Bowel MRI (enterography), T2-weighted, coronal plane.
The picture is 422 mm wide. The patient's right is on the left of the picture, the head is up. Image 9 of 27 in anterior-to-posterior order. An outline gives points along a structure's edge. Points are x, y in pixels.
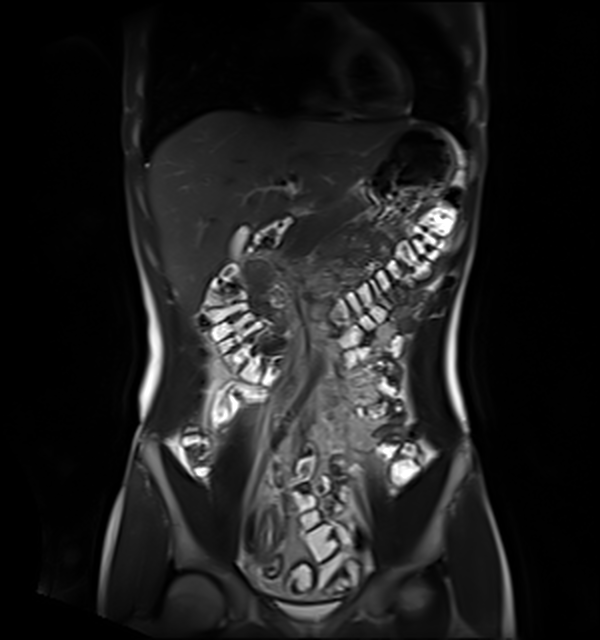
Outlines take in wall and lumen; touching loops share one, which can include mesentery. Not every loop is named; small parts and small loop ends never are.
The slice passes through the stomach on the left side, the duodenum, the small intestine on both sides, the ascending colon on the right side, the transverse colon on both sides and the sigmoid colon.
Stomach: outline (414, 124) (431, 126) (445, 136) (455, 154) (455, 173) (433, 197) (407, 217) (393, 225) (378, 225) (370, 219) (378, 211) (378, 206) (366, 195) (366, 182) (394, 140).
The duodenum occupies outline (282, 214) (291, 214) (293, 223) (279, 245) (275, 249) (260, 249) (246, 255) (244, 246) (254, 232) (262, 224).
Small intestine, 8 separate parts: outline (232, 376) (244, 384) (271, 390) (269, 397) (265, 403) (244, 405) (221, 433) (210, 433) (210, 404); outline (248, 262) (267, 264) (275, 272) (275, 279) (271, 283) (281, 284) (285, 288) (287, 307) (281, 318) (285, 335) (275, 317) (262, 315) (254, 309) (250, 301) (250, 290) (242, 273) (242, 268); outline (266, 508) (273, 508) (277, 512) (275, 541) (269, 554) (270, 560) (274, 556) (283, 558) (283, 571) (277, 583) (264, 581) (258, 575) (258, 566) (254, 561) (254, 554) (260, 551) (260, 516); outline (298, 560) (315, 562) (313, 573) (317, 589) (301, 595) (292, 593) (282, 581) (286, 572); outline (310, 450) (317, 454) (317, 467) (311, 480) (314, 486) (322, 474) (328, 473) (328, 462) (334, 454) (341, 452) (350, 462) (357, 462) (359, 467) (347, 480) (349, 491) (345, 509) (335, 518) (339, 521) (324, 521) (311, 529) (304, 529) (300, 537) (298, 512) (290, 501) (290, 486) (294, 481) (292, 466); outline (356, 224) (363, 226) (366, 232) (385, 232) (396, 240) (401, 239) (395, 244) (393, 253) (385, 258) (383, 267) (354, 283) (356, 280) (346, 269) (342, 254) (338, 253) (335, 265) (328, 267) (322, 261) (322, 248) (332, 236); outline (390, 316) (393, 316) (393, 323) (379, 330) (382, 336) (387, 336) (396, 326) (411, 330) (411, 339) (399, 360) (403, 366) (401, 393) (409, 425) (395, 457) (391, 461) (380, 461) (372, 453) (376, 443) (372, 432) (380, 422) (364, 421) (352, 415) (354, 398) (373, 392) (374, 386) (368, 383) (358, 387) (347, 375) (340, 373) (338, 364) (340, 350) (351, 352) (371, 344) (378, 328); outline (434, 268) (435, 279) (431, 282) (433, 293) (421, 315) (414, 317) (407, 305) (400, 304) (418, 282) (432, 275).
The ascending colon is seen at outline (188, 424) (199, 428) (211, 444) (209, 475) (205, 479) (192, 477) (178, 463) (176, 457) (178, 436).
Transverse colon, 2 separate parts: outline (228, 260) (235, 260) (241, 266) (237, 281) (249, 292) (253, 311) (275, 318) (289, 340) (287, 349) (281, 352) (285, 358) (285, 375) (273, 389) (244, 383) (228, 373) (214, 349) (212, 334) (200, 331) (196, 304) (202, 288) (216, 266); outline (446, 186) (461, 188) (459, 217) (431, 275) (418, 281) (407, 292) (395, 311) (377, 328) (371, 343) (351, 351) (338, 349) (324, 323) (324, 314) (332, 298) (340, 286) (355, 284) (383, 268) (396, 244) (410, 235) (416, 216) (429, 208).
The sigmoid colon lies in 2 separate regions: outline (324, 522) (343, 522) (351, 532) (353, 545) (342, 545) (341, 549) (347, 550) (349, 557) (361, 564) (361, 575) (347, 595) (326, 597) (318, 591) (314, 573) (316, 562) (302, 545) (302, 532); outline (412, 426) (421, 448) (421, 471) (403, 487) (396, 487) (397, 495) (390, 497) (388, 490) (394, 486) (388, 479) (388, 466) (400, 451) (400, 446) (408, 437) (408, 430).